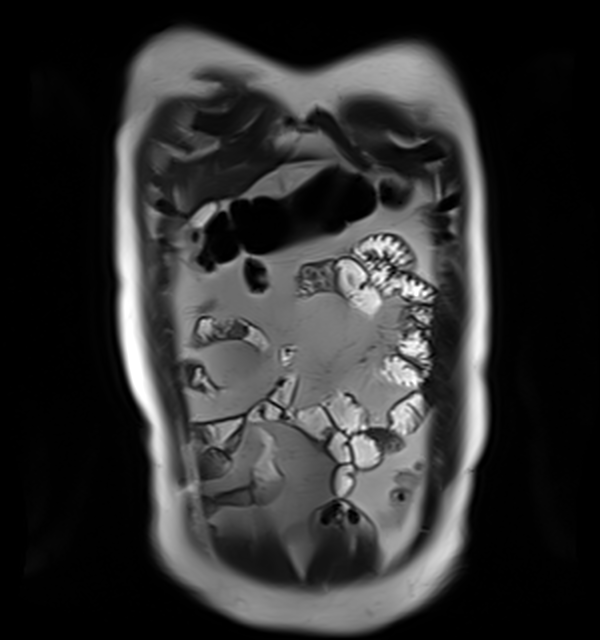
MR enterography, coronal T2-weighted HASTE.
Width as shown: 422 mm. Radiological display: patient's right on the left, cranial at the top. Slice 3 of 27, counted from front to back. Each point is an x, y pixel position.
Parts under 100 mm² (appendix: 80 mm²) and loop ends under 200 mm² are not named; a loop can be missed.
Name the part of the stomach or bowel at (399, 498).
Sigmoid colon.
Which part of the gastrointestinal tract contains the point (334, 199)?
Transverse colon.
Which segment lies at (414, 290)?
Small bowel.
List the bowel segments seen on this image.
This slice shows the small bowel on both sides, the transverse colon on both sides and the sigmoid colon on the left side.